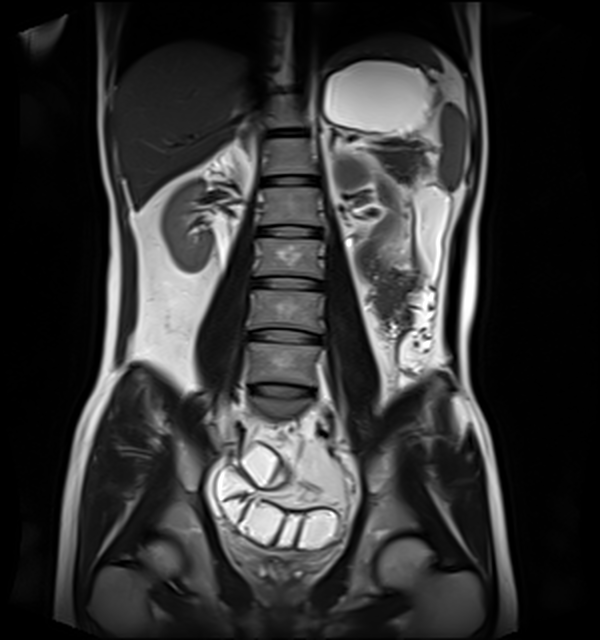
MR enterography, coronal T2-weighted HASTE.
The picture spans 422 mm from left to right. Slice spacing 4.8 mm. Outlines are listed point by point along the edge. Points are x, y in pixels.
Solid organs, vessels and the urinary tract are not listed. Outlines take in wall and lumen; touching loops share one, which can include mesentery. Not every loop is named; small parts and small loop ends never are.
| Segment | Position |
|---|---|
| stomach | outline 360,58 393,58 409,62 421,66 437,82 441,101 425,131 407,141 384,139 379,135 366,135 330,125 322,117 322,80 328,72 |
| duodenum | outline 224,152 231,154 237,169 229,181 214,183 208,179 206,170 210,162 |
| jejunum/ileum | outline 226,464 235,464 253,486 253,493 235,525 222,517 214,499 214,478; outline 370,238 379,238 388,250 403,250 411,254 415,272 415,281 405,294 405,313 409,323 391,345 384,343 376,331 376,318 366,307 370,284 356,267 356,248 |
| descending colon | outline 422,180 435,182 447,190 453,198 453,209 445,234 443,267 437,284 431,349 425,354 419,377 402,387 398,383 394,350 396,340 410,323 406,313 406,294 416,281 412,263 410,190 |
| sigmoid colon | outline 252,498 265,498 292,510 312,506 333,508 341,518 339,539 333,545 311,553 262,549 236,531 236,524; outline 252,442 271,446 283,458 293,472 287,485 275,491 260,491 248,481 238,462 |